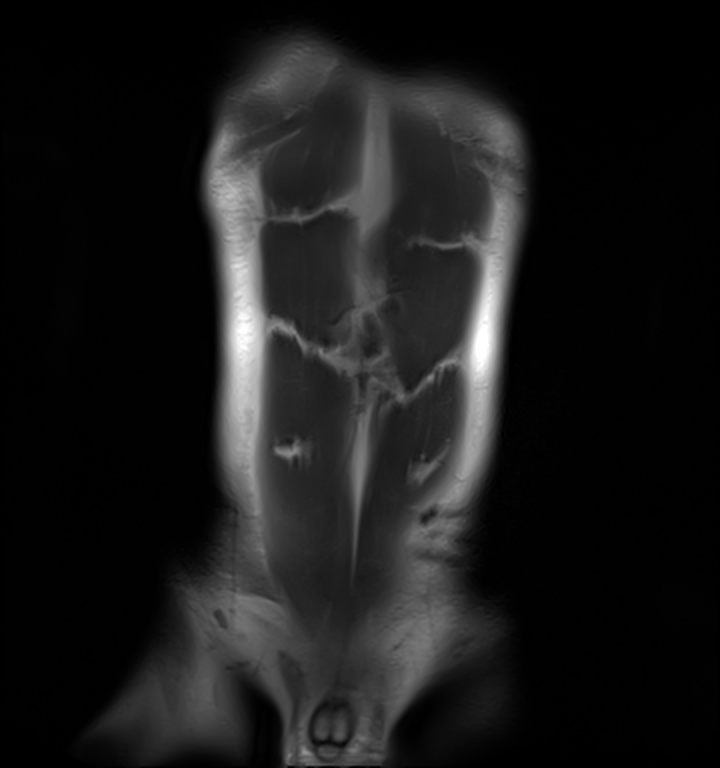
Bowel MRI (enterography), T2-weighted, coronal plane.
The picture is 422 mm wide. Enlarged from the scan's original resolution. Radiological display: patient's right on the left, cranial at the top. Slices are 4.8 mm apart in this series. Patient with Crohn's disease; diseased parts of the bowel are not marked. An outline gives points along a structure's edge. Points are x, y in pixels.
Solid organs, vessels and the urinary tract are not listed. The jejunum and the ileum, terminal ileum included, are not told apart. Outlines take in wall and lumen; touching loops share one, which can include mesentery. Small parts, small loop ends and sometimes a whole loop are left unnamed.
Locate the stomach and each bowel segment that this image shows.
Seen on this image: the transverse colon.
The transverse colon is seen at outline (368, 316) (385, 326) (391, 339) (379, 355) (366, 359) (360, 355) (360, 334).